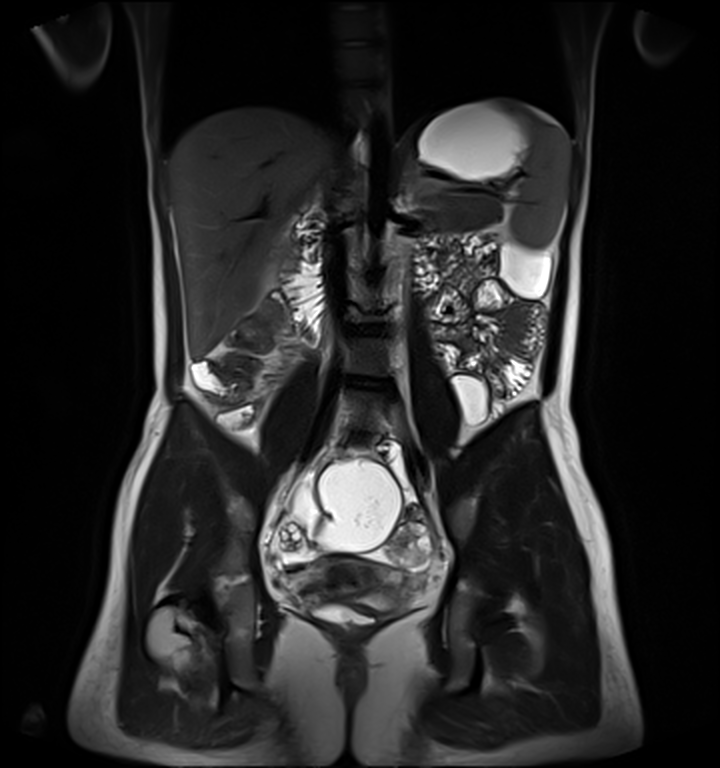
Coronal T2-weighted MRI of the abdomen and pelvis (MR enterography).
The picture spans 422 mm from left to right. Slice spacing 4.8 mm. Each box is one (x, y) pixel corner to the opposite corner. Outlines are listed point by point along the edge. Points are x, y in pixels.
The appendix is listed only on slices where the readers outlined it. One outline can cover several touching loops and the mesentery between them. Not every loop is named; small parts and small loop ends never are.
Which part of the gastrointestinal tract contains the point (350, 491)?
Sigmoid colon.
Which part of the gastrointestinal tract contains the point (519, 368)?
Small intestine.
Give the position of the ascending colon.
Outline 268,290 279,292 283,298 285,327 277,334 271,353 259,360 261,369 255,387 237,399 198,395 192,387 190,362 202,354 225,354 228,334 244,316 254,313.
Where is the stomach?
Box (414, 100) to (531, 185).
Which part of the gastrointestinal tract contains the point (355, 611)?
Rectum.
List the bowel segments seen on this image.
This slice shows the stomach on the left side, the duodenum on the right side, the small intestine on both sides, the cecum on the right side, the ascending colon on the right side, the descending colon on the left side, the sigmoid colon and the rectum.